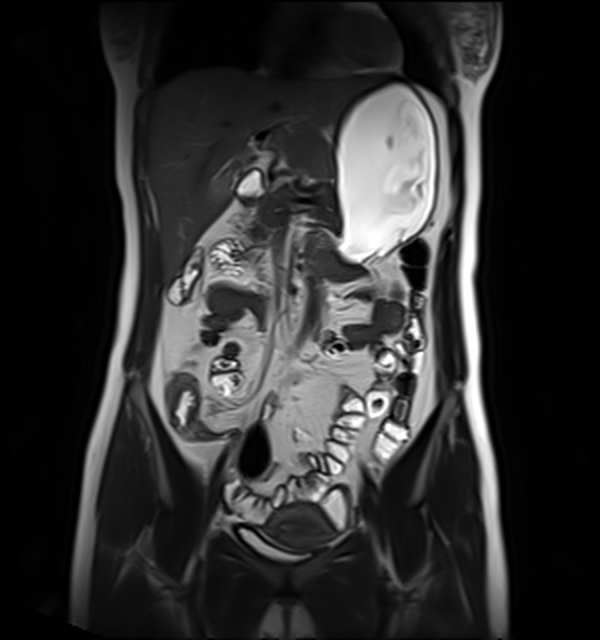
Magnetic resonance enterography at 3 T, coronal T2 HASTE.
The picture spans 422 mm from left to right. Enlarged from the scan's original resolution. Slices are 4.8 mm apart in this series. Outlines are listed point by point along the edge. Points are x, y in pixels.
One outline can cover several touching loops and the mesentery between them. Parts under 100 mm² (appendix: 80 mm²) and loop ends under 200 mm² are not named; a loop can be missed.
The stomach is seen at outline 392,80 411,84 423,96 433,114 439,142 437,201 435,211 421,233 400,243 389,255 377,261 356,265 344,261 334,247 340,229 336,168 332,155 334,132 340,116 358,96.
The duodenum lies in 2 separate regions: outline 254,166 263,172 267,191 257,201 238,199 234,186 238,178; outline 308,230 323,230 329,236 329,245 317,256 313,269 302,271 298,258 302,251 304,234.
The small bowel appears in 5 parts: outline 212,282 225,282 263,294 267,298 267,309 263,319 256,319 251,311 246,311 239,321 222,331 221,339 210,347 200,341 200,330 202,316 208,313 204,294; outline 222,238 241,238 253,246 247,254 245,271 239,277 220,273 208,259 210,248; outline 226,342 237,342 241,348 237,359 243,372 243,383 235,397 220,395 208,379 210,362 222,351; outline 394,286 403,290 404,304 409,292 403,341 409,344 413,361 406,359 405,367 395,374 395,397 387,415 365,422 355,438 345,469 331,478 329,487 317,503 298,501 284,505 276,509 263,525 248,523 230,513 222,501 222,486 228,480 241,478 256,494 271,496 274,488 290,476 303,476 308,468 298,459 298,454 324,451 324,440 338,411 340,386 347,384 363,396 372,385 374,358 365,347 332,359 320,349 316,334 320,330 331,330 341,336 342,326 346,324 369,324 372,302 360,301 348,294 358,288 375,288 382,298 387,298, not counting the area inside outline 400,332 401,339 396,339 391,345 386,345 384,340 388,336 395,336; outline 330,250 336,260 346,266 363,268 365,275 345,283 336,283 322,277 314,269 314,262 322,252.
Appendix: outline 200,426 206,432 229,432 230,430 239,430 241,432 241,439 236,443 234,441 234,438 236,437 235,435 232,435 231,437 204,437 198,431.
The cecum is seen at outline 166,408 193,408 195,410 195,419 193,420 195,427 191,428 193,430 191,441 186,441 181,435 178,435 178,432 170,425.
Ascending colon, 2 separate parts: outline 176,372 187,372 197,380 197,411 193,407 166,407 164,388; outline 196,246 203,248 201,277 191,297 181,305 174,305 166,297 168,286 180,273 184,262.
The transverse colon lies in 2 separate regions: outline 410,370 417,376 415,393 413,397 398,397 394,382 402,372; outline 412,238 423,238 429,246 427,283 423,291 410,289 400,271 398,252.
Descending colon: outline 412,290 423,292 425,296 425,307 419,312 417,319 423,324 427,340 423,355 419,356 419,365 415,369 412,369 414,352 410,344 404,341 404,322 410,309.
Sigmoid colon, 3 separate parts: outline 252,424 261,424 265,428 271,459 259,479 246,481 236,469 236,460 246,432; outline 336,484 347,484 351,490 349,527 345,531 336,531 330,525 320,505 326,492; outline 396,396 411,398 411,411 407,418 409,437 389,461 378,463 370,446 380,422 388,415 392,400.